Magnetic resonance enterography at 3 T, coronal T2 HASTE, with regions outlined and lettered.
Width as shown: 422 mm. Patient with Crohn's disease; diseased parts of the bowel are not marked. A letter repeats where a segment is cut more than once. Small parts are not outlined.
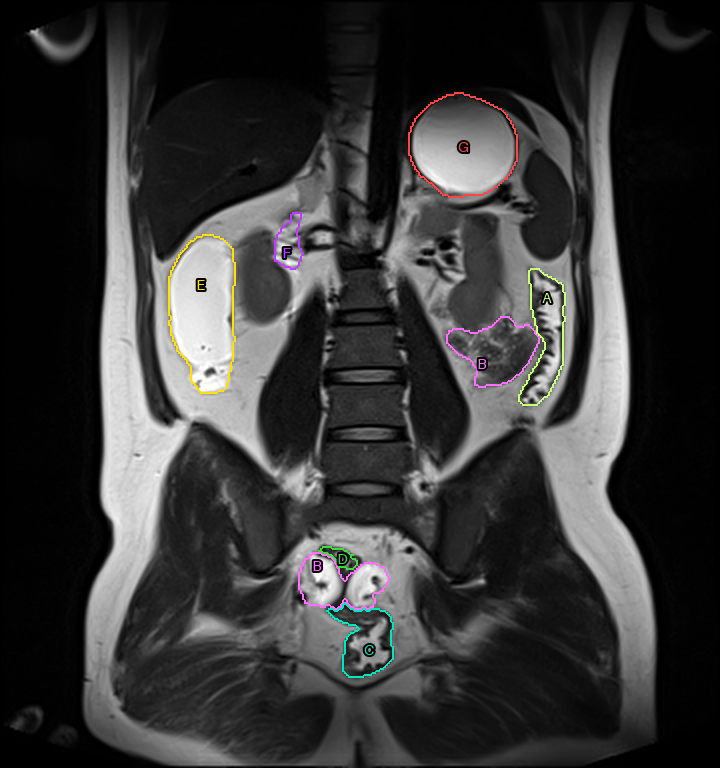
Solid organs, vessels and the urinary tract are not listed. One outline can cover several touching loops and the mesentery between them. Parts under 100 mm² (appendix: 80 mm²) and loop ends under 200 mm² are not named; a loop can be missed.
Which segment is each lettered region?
A: descending colon
B: small intestine
C: rectum
D: sigmoid colon
E: ascending colon
F: duodenum
G: stomach